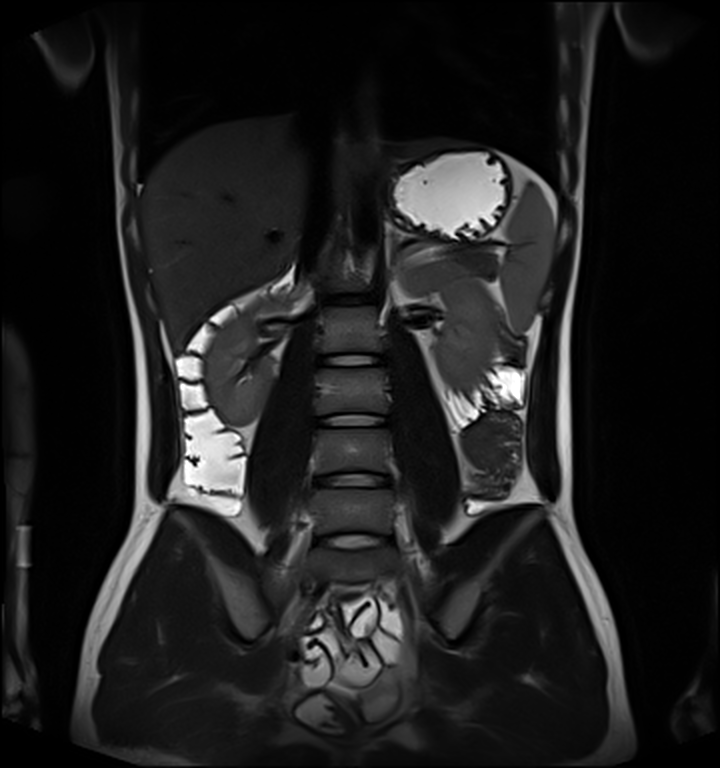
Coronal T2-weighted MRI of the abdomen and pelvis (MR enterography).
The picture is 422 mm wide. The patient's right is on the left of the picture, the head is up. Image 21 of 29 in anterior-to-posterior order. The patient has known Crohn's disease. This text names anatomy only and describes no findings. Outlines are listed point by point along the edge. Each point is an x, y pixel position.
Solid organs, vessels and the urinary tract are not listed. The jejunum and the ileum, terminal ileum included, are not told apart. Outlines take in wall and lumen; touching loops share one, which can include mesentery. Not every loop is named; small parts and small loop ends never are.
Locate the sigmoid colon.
Outline 348,592 363,592 361,595 352,595 347,599 340,599 337,604 341,608 343,623 353,636 353,641 348,639 337,627 334,629 336,622 331,615 326,613 328,604 334,598; outline 466,494 497,501 483,513 468,517 462,507 462,498.
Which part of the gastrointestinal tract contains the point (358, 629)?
Small bowel.
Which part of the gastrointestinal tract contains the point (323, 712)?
Rectum.
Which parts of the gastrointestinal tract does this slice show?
Seen on this image: the stomach on the left side, the duodenum on the right side, the small bowel, the ascending colon on the right side, the descending colon on the left side, the sigmoid colon and the rectum.